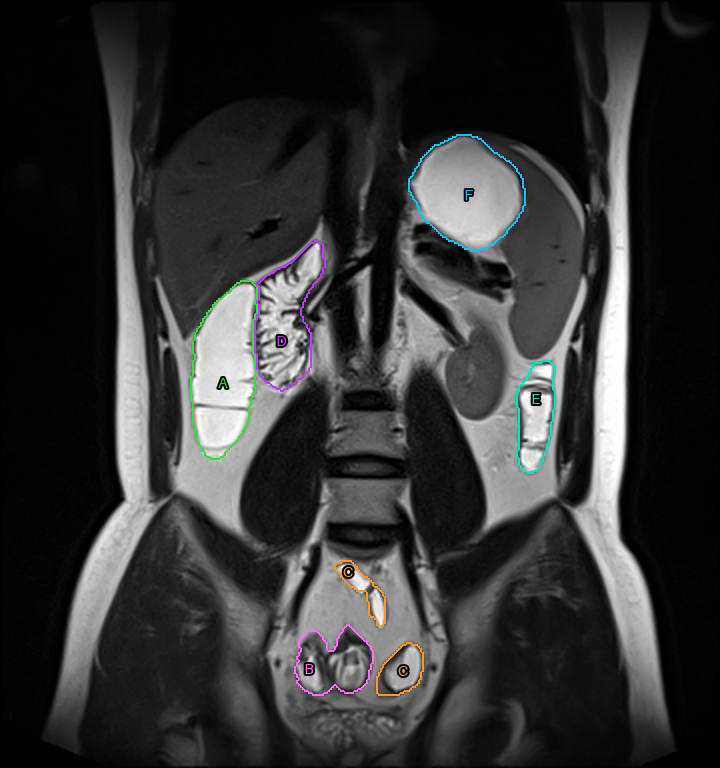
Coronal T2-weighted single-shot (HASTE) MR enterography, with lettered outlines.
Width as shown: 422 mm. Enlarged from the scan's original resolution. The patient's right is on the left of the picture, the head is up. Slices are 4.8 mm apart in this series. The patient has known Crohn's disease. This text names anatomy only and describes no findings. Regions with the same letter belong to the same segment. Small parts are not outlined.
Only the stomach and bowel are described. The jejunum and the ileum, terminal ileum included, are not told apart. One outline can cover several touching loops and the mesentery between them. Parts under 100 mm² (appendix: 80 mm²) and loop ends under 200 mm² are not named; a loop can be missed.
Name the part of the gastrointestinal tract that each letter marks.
A: ascending colon
B: jejunum/ileum
C: sigmoid colon
D: duodenum
E: descending colon
F: stomach